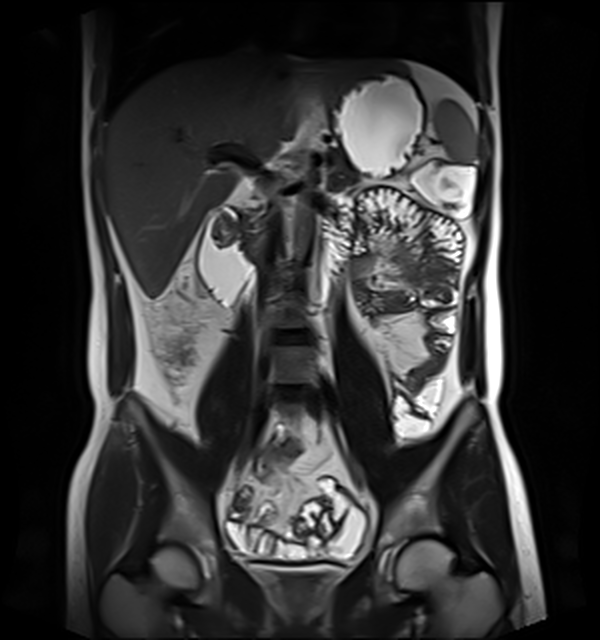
MR enterography, coronal T2-weighted HASTE.
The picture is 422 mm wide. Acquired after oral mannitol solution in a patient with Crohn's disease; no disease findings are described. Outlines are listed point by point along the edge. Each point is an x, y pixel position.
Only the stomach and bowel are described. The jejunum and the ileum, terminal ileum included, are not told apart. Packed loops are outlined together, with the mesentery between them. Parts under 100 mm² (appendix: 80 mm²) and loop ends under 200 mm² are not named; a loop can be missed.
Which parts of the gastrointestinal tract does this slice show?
Seen on this image: the stomach on both sides, the duodenum on both sides, the small intestine on both sides, the cecum on the right side, the transverse colon on the left side and the sigmoid colon.
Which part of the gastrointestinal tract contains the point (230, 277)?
Duodenum.
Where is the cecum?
Outline 166,348 180,354 189,354 189,371 185,381 179,385 170,383 164,375 160,354.
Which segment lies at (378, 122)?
Stomach.
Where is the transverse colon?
Outline 430,158 473,164 477,168 475,201 471,208 473,215 452,219 449,213 442,213 410,187 408,174.
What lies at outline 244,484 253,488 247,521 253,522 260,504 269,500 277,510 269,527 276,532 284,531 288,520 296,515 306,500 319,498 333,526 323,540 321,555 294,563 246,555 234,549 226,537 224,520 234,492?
Small intestine.
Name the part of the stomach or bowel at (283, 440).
Sigmoid colon.